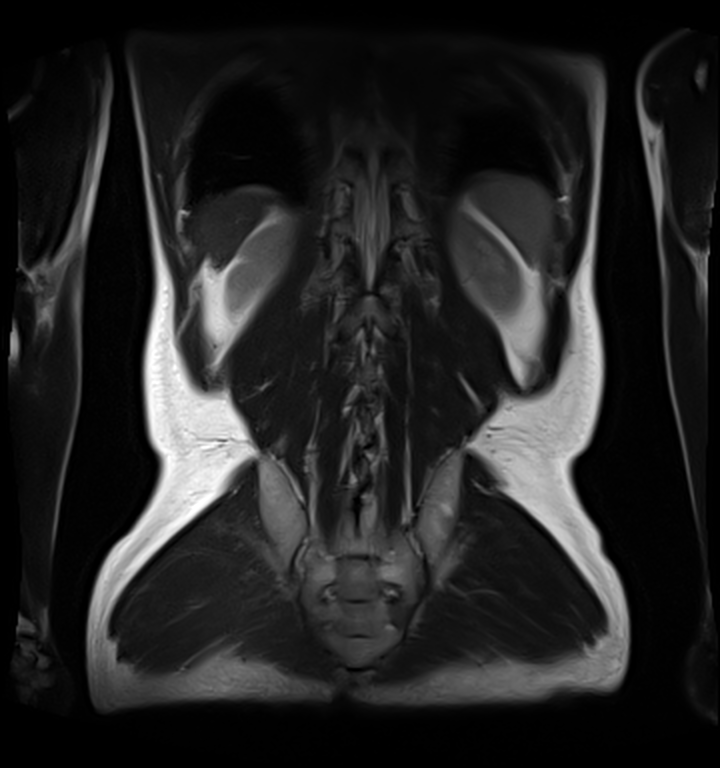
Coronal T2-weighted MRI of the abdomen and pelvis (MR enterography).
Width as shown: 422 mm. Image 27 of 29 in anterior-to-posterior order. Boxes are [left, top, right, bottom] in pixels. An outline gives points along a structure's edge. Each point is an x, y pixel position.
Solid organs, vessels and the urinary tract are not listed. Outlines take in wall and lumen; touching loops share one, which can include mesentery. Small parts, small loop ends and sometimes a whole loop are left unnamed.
No stomach, small bowel, colon or rectum is identified on this slice.